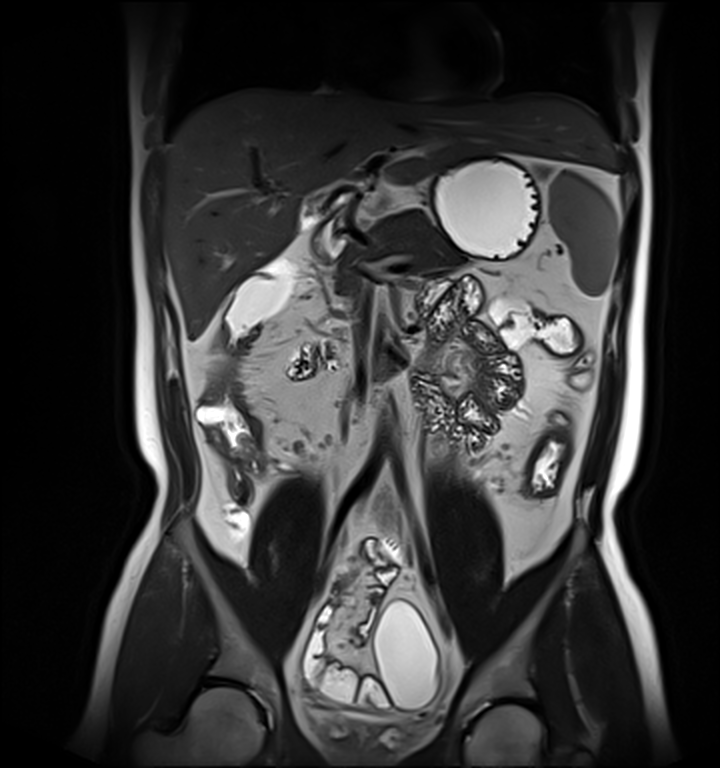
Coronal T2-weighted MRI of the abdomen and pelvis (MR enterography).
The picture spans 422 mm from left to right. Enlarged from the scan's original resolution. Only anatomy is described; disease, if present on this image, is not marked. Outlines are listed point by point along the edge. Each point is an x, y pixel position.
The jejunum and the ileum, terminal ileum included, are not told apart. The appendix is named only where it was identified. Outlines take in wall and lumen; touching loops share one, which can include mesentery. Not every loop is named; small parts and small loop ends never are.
The slice passes through the stomach to the left of the midline, the duodenum, the small intestine on both sides of the midline, the appendix to the right of the midline, the cecum to the right of the midline, the ascending colon to the right of the midline, the transverse colon to the left of the midline, the descending colon to the left of the midline and the sigmoid colon.
Gastrointestinal tract on this slice:
- Stomach: outline 494,154 523,164 541,194 537,231 527,249 509,261 486,261 458,251 436,223 428,205 430,184 438,172 470,158
- Duodenum: outline 328,216 339,220 347,247 335,261 322,263 310,249 310,236 314,226; outline 426,280 429,280 427,297 431,300 431,307 417,327 410,327 404,323 404,310 414,301
- Small intestine: outline 250,414 261,420 265,451 277,462 277,467 261,479 232,459 222,429 224,422 245,420; outline 228,504 245,508 251,516 251,527 243,537 234,535 226,523 224,510; outline 320,334 329,334 337,340 339,369 320,371 307,381 290,381 284,373 290,354 300,344 315,340; outline 366,536 395,540 403,556 401,571 377,608 365,645 356,647 350,641 352,630 370,609 366,586 372,581 370,564 366,561 359,568 357,577 347,586 341,596 341,605 325,628 325,651 360,674 375,676 385,692 389,709 336,705 312,691 304,683 300,671 302,650 314,618 330,595 334,580 352,569 354,556 360,557 358,546; outline 460,274 473,274 481,280 485,305 479,317 499,332 497,335 508,348 517,350 525,374 521,401 531,410 527,421 511,409 502,411 501,429 477,459 470,459 447,443 432,443 424,437 408,383 408,372 424,355 428,343 422,320 432,307 428,297 430,280, minus the area inside outline 450,340 461,340 467,346 467,353 463,356 467,385 457,397 452,397 444,389 440,360 436,355 440,346
- Appendix: outline 232,466 243,468 253,476 255,499 249,507 234,503 228,495 226,476
- Cecum: outline 220,420 225,420 221,429 229,446 229,455 241,466 232,465 229,473 212,446 208,445 202,429 202,426
- Ascending colon: outline 274,258 293,262 297,279 285,307 263,324 259,337 251,344 251,353 239,364 237,381 243,384 241,393 249,417 200,425 194,408 206,385 206,370 212,362 228,357 221,351 208,351 210,336 238,284 271,264
- Transverse colon: outline 500,294 513,294 527,300 537,306 541,316 541,323 533,330 531,339 526,339 515,349 508,347 486,311 490,300
- Descending colon: outline 552,410 561,410 571,418 573,459 565,468 565,487 559,497 530,501 520,493 518,470 534,442 550,427 548,416; outline 540,310 569,316 579,324 585,347 595,352 595,379 587,391 578,393 566,383 571,355 554,355 532,339 534,330 542,323
- Sigmoid colon: outline 394,598 405,598 419,608 441,658 439,691 429,705 415,711 392,707 376,677 372,634 382,608